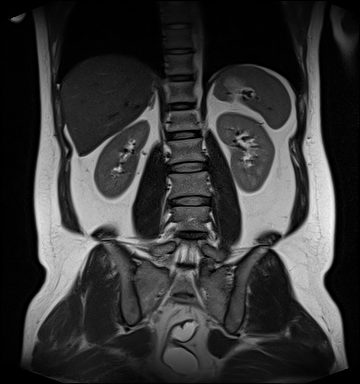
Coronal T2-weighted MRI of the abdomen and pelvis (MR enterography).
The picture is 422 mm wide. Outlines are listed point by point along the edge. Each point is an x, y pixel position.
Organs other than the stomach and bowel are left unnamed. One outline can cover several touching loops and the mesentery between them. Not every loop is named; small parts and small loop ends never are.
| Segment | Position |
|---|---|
| rectum | outline 187,319 196,320 199,325 193,337 181,344 196,356 199,367 192,374 181,375 164,364 160,356 170,328 174,324 |